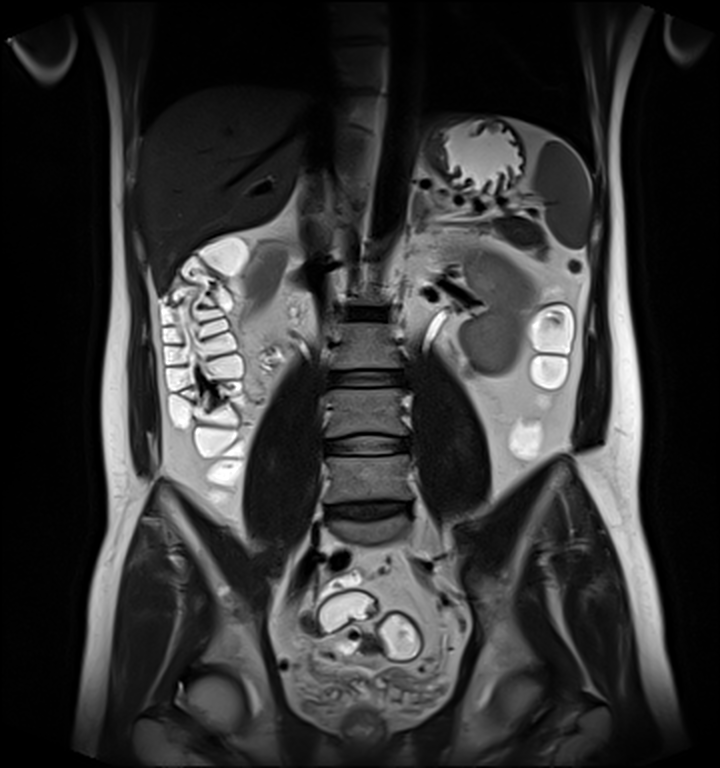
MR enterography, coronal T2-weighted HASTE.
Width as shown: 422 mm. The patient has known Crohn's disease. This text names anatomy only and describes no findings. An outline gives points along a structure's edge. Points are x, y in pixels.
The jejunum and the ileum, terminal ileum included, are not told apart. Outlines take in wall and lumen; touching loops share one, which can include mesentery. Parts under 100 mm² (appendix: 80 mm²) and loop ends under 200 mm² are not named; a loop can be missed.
{"stomach": "outline 464,116 499,118 519,134 525,148 525,171 511,189 497,195 466,195 452,189 430,167 426,159 430,132 444,122", "small intestine": "outline 350,570 361,574 361,587 379,602 379,611 359,624 373,636 375,653 336,657 330,651 330,640 308,635 300,618 316,609 316,594 330,578", "ascending colon": "outline 224,234 245,234 251,242 251,257 237,278 239,289 233,292 233,311 227,316 237,338 237,349 245,360 241,386 245,401 237,408 241,414 239,435 245,444 245,463 227,499 214,503 212,488 206,481 210,462 194,449 192,430 174,427 166,413 158,310 182,264 198,248", "descending colon": "outline 518,420 539,420 543,426 539,451 527,461 516,459 508,449 510,430; outline 548,296 571,306 577,331 567,381 551,394 549,405 542,407 538,403 538,388 528,379 528,362 534,350 526,337 526,324", "sigmoid colon": "outline 390,610 409,614 421,628 423,649 413,661 388,661 374,643 374,624", "rectum": "outline 354,706 371,706 387,722 387,735 381,745 373,749 358,749 346,741 340,731 340,722"}